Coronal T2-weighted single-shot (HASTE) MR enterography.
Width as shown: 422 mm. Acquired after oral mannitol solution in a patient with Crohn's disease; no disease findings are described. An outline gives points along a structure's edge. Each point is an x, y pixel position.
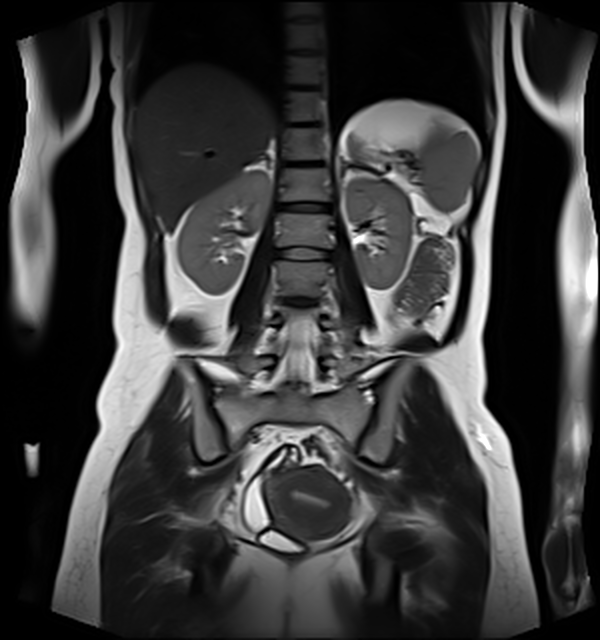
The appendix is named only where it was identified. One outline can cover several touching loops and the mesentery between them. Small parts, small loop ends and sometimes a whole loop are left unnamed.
Seen on this image: the stomach to the left of the midline, the small intestine to the left of the midline, the descending colon to the left of the midline, the sigmoid colon and the rectum.
Stomach: outline 382,98 415,98 443,110 443,117 425,145 403,163 374,163 364,157 352,141 350,130 354,112.
The small intestine is seen at outline 442,236 447,236 457,254 449,293 443,301 413,321 408,319 397,325 390,323 388,312 392,309 394,292 406,277 418,244 424,238.
Descending colon, 2 separate parts: outline 412,190 421,192 434,208 449,216 453,224 451,237 424,237 416,231 416,216 410,205; outline 440,302 443,302 443,307 435,317 428,319 423,327 414,327 414,320 416,318 429,312.
The sigmoid colon occupies outline 308,436 317,436 321,440 321,447 329,461 276,467 290,457 292,444 301,444.
The rectum is seen at outline 282,444 291,444 291,453 283,463 267,470 263,495 273,518 273,527 307,544 307,551 299,555 282,553 258,543 256,534 248,531 240,519 244,486 262,467 264,460.